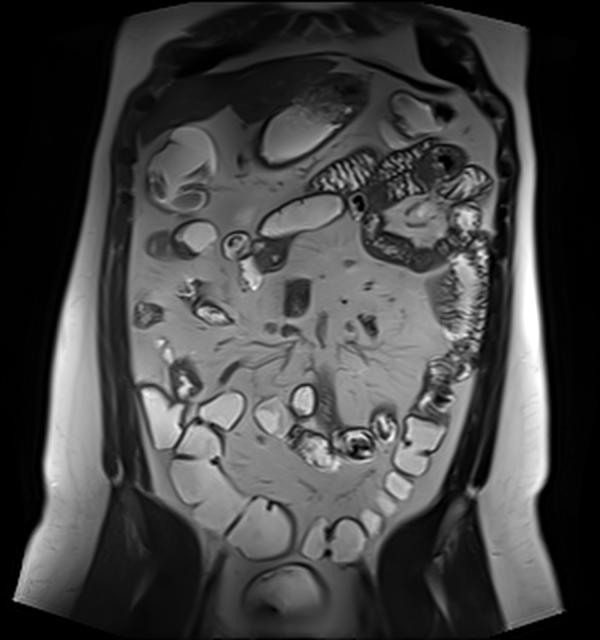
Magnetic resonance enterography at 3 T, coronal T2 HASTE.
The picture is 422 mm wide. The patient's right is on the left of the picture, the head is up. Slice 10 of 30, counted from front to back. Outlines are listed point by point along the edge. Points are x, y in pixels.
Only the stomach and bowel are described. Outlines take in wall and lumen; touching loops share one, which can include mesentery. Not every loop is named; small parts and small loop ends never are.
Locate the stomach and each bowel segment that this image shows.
Stomach: outline 330,72 349,72 367,82 367,107 307,159 285,169 262,167 254,159 252,146 264,120 306,84.
The jejunum/ileum appears in 8 parts: outline 138,300 159,304 163,308 163,319 151,327 138,329 132,321 134,306; outline 198,218 209,220 217,228 217,239 197,257 156,259 146,253 146,240 152,234 171,232 180,224; outline 160,336 169,342 176,358 191,360 203,382 201,391 189,401 174,397 170,391 168,368 154,347 154,340; outline 188,276 205,282 205,297 221,306 233,318 233,323 208,325 190,311 190,306 176,295; outline 430,136 446,144 457,144 467,154 470,164 481,166 493,178 493,189 481,204 481,227 489,234 491,254 487,327 473,373 451,386 455,399 447,413 439,415 424,415 412,406 422,387 426,362 443,356 452,347 434,317 426,291 426,282 439,276 448,267 447,263 425,273 416,273 403,265 376,259 362,245 360,224 347,213 325,227 298,233 289,244 285,265 266,273 261,287 255,291 242,287 238,264 226,259 220,251 220,240 228,232 245,230 253,236 258,222 270,210 303,196 308,180 326,164 362,146 385,156 392,150 411,146, excluding the area inside outline 426,194 433,194 443,204 447,227 431,245 418,247 409,237 386,229 384,212 410,196; outline 322,380 333,386 337,415 344,426 365,426 374,408 391,406 399,424 397,439 380,443 371,461 348,459 337,471 330,473 308,465 283,439 262,431 256,425 254,406 260,400 277,396 285,402 298,384 317,384, excluding the area inside outline 310,420 315,424 315,429 312,429 311,427 306,427 304,425 304,422 309,422; outline 294,278 307,278 311,282 309,307 299,317 286,317 284,288 286,282; outline 358,314 371,314 372,316 375,316 375,321 377,322 377,335 372,337 364,331 362,324 358,321.
Cecum: outline 140,384 157,384 170,396 189,404 183,433 175,449 156,451 150,445 136,395.
The transverse colon lies in 2 separate regions: outline 188,124 207,130 213,138 217,146 217,171 207,182 209,201 205,207 191,215 166,213 154,207 144,193 146,166 150,156 164,145 168,134 174,128; outline 394,90 407,90 432,102 449,104 455,110 455,117 435,133 388,147 380,139 378,124 388,115 388,98.
The descending colon lies at outline 410,412 428,418 449,416 447,433 431,454 427,471 413,478 415,483 407,497 395,502 395,511 391,515 382,515 376,507 376,498 384,491 384,478 390,469 392,454 402,439 404,418.
Sigmoid colon: outline 226,390 245,394 249,402 243,419 223,440 225,453 221,465 237,484 237,489 246,496 261,494 281,502 295,516 300,534 318,516 333,522 340,516 357,516 364,508 375,506 385,516 383,531 367,544 357,561 351,565 334,565 325,559 306,559 297,551 273,561 248,561 228,547 221,537 200,527 192,517 190,508 172,487 168,466 198,408.